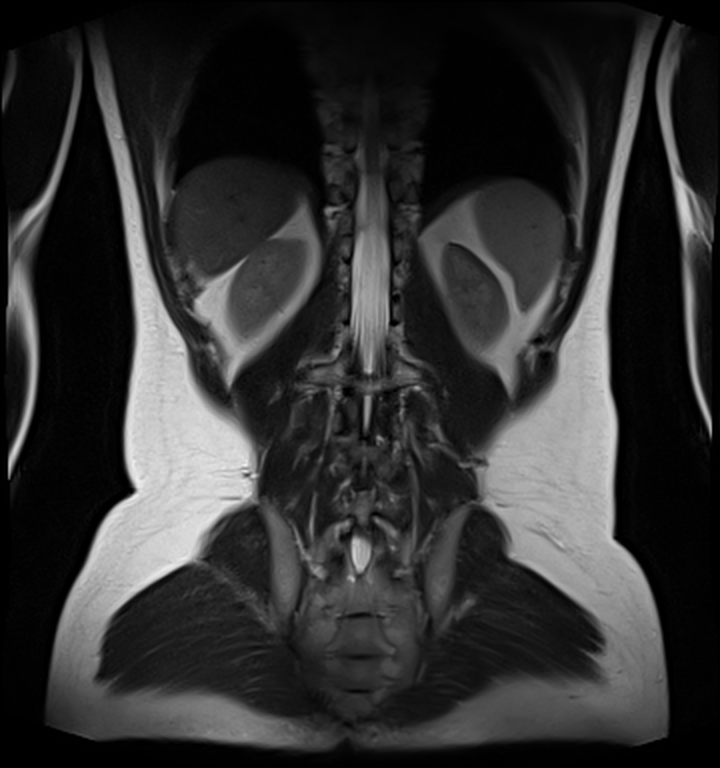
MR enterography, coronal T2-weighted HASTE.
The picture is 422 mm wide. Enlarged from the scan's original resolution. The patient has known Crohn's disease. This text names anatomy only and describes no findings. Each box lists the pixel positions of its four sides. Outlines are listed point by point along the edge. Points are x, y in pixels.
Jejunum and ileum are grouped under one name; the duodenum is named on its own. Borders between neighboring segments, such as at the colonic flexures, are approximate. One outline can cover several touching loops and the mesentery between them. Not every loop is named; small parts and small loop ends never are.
No stomach, small bowel, colon or rectum is identified on this slice.